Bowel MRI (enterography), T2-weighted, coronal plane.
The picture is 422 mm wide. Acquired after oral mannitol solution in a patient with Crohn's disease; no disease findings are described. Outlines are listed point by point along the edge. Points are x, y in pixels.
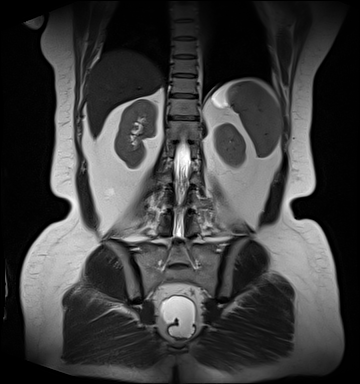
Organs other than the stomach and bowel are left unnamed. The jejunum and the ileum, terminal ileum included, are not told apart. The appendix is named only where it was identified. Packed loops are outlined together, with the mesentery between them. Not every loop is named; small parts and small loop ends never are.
This slice shows the stomach on the patient's left, the sigmoid colon and the rectum.
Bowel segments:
- Stomach: outline (234, 79) (246, 79) (246, 80) (237, 81) (228, 88) (227, 102) (229, 103) (229, 106) (215, 107) (212, 105) (211, 95) (213, 92) (225, 83)
- Sigmoid colon: outline (173, 294) (184, 295) (190, 300) (176, 319) (171, 324) (168, 324) (163, 320) (158, 307) (164, 298)
- Rectum: outline (191, 300) (196, 309) (196, 317) (193, 324) (195, 332) (186, 339) (174, 339) (167, 333) (167, 328) (178, 318)